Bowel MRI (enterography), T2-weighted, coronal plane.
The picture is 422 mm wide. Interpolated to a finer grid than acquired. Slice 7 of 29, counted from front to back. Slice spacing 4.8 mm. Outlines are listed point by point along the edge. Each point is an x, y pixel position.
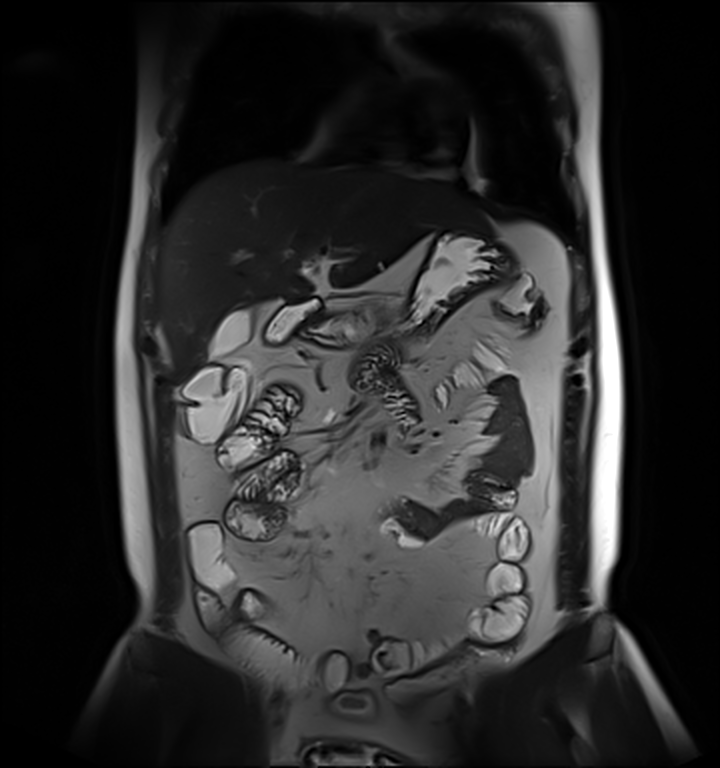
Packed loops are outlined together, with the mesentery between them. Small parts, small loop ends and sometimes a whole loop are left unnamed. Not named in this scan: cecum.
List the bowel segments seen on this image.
Seen on this image: the stomach on both sides of the midline, the small intestine (jejunum and ileum) on both sides of the midline, the ascending colon to the right of the midline, the transverse colon on both sides of the midline, the descending colon to the left of the midline and the sigmoid colon.
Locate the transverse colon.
Outline (246, 362) (253, 374) (255, 401) (243, 417) (214, 443) (216, 420) (228, 389) (230, 368) (232, 364); outline (484, 336) (499, 340) (509, 364) (507, 369) (494, 375) (479, 389) (454, 391) (447, 409) (438, 409) (434, 388) (456, 364) (468, 359) (474, 342); outline (522, 272) (529, 272) (535, 278) (535, 285) (541, 292) (525, 326) (529, 335) (524, 335) (524, 330) (515, 323) (500, 321) (490, 307) (490, 300).
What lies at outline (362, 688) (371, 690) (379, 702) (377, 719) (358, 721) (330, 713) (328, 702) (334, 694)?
Sigmoid colon.
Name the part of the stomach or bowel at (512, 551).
Small intestine (jejunum and ileum).
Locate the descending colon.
Outline (466, 634) (476, 640) (494, 642) (505, 642) (516, 634) (523, 636) (523, 639) (519, 647) (513, 651) (482, 651) (470, 649) (464, 643); outline (540, 294) (545, 296) (549, 304) (549, 313) (543, 325) (530, 335) (526, 326) (534, 313) (534, 304).
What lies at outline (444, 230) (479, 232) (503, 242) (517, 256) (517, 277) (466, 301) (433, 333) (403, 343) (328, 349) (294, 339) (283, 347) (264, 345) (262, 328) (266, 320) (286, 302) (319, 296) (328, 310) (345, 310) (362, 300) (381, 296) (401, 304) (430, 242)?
Stomach.